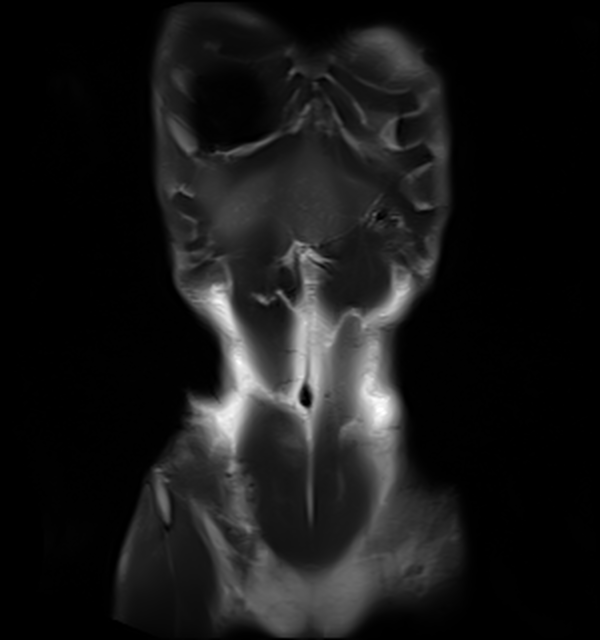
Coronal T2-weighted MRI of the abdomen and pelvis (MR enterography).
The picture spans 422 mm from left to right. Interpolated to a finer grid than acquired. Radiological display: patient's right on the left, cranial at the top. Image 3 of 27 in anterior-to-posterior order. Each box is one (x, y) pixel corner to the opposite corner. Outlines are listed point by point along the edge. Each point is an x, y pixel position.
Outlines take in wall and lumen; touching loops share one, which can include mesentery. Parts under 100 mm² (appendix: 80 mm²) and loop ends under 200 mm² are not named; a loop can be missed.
This slice shows the stomach to the left of the midline.
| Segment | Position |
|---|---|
| stomach | box (370, 210) to (401, 229) |